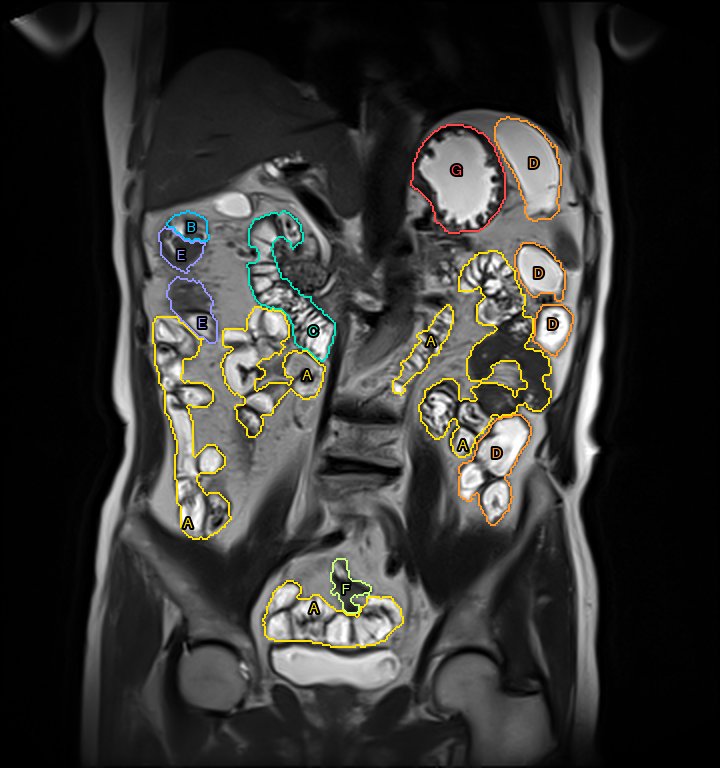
Coronal T2-weighted MRI of the abdomen and pelvis (MR enterography), with lettered outlines.
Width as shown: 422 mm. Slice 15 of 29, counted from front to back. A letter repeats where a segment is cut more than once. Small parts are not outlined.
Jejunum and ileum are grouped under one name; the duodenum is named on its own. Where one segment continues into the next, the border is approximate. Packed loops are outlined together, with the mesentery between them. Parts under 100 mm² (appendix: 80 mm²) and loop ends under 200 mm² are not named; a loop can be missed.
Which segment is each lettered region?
A: jejunum/ileum
B: transverse colon
C: duodenum
D: descending colon
E: ascending colon
F: sigmoid colon
G: stomach